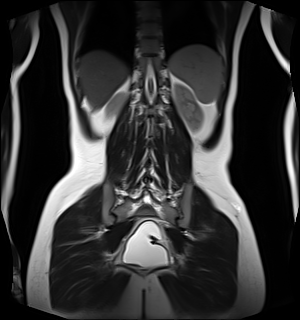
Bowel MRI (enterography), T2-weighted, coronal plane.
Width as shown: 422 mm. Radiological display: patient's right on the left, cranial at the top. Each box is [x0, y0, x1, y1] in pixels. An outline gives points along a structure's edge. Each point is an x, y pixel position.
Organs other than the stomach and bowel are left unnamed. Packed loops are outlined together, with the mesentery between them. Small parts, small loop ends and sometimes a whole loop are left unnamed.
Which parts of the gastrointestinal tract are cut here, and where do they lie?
The sigmoid colon is seen at outline 145,220 153,220 158,224 162,234 161,239 159,239 156,236 159,229 151,226 148,223 148,221.
The rectum is seen at box [121, 221, 169, 269].